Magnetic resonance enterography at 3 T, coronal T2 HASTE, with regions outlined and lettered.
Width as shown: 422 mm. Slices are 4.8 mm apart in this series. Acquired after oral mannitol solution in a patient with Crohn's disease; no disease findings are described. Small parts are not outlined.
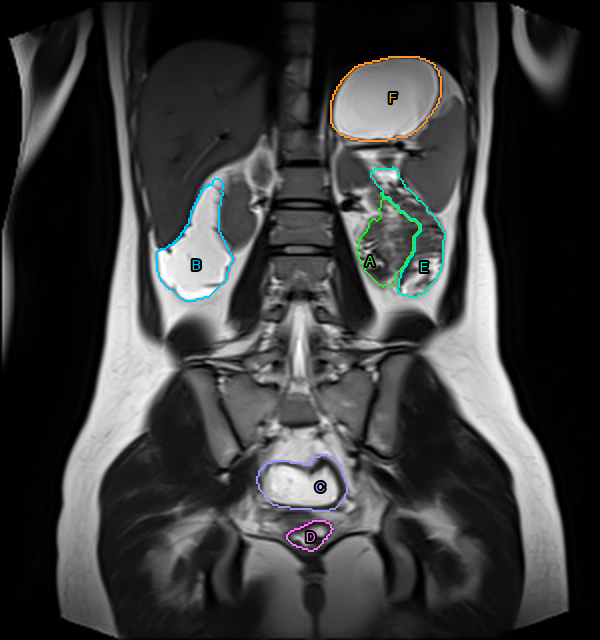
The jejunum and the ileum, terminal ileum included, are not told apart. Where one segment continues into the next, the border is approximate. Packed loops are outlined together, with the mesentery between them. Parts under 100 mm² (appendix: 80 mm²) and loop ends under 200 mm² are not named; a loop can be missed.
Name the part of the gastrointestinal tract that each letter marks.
A: small bowel
B: ascending colon
C: sigmoid colon
D: rectum
E: descending colon
F: stomach